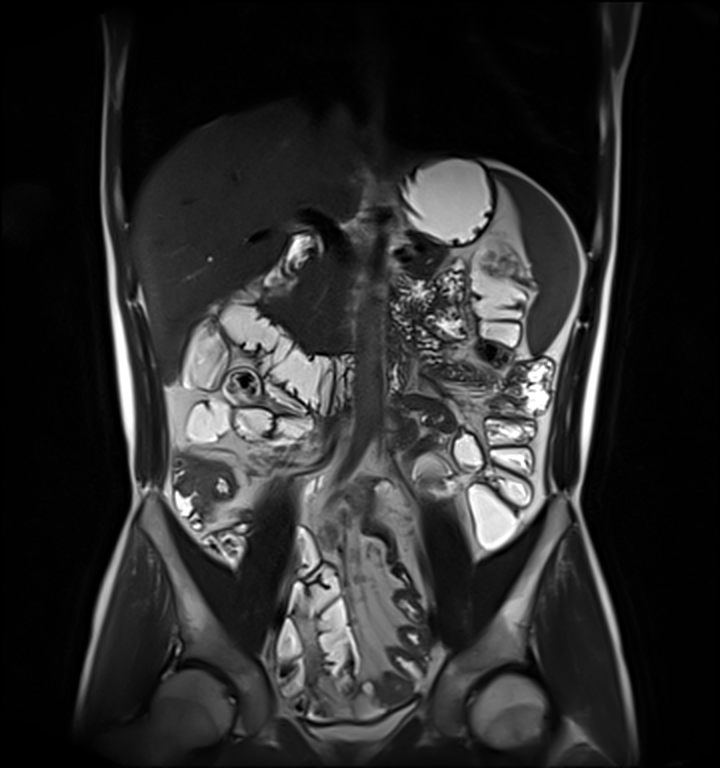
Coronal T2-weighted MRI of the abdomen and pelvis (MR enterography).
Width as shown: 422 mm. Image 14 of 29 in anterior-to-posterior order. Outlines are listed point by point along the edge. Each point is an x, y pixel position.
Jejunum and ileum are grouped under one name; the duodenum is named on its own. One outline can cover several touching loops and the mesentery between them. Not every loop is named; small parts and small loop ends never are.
Stomach and bowel:
- Stomach: outline (446, 154) (477, 158) (491, 170) (497, 186) (495, 215) (485, 233) (467, 247) (444, 247) (412, 231) (398, 199) (398, 184) (408, 170) (428, 158)
- Duodenum: outline (298, 230) (309, 230) (315, 236) (317, 253) (291, 281) (270, 291) (263, 298) (261, 309) (304, 350) (351, 352) (355, 356) (351, 401) (331, 417) (312, 413) (295, 397) (268, 385) (258, 375) (254, 360) (226, 339) (216, 319) (228, 296) (261, 276) (280, 257) (290, 234); outline (400, 272) (423, 276) (429, 281) (423, 295) (415, 300) (415, 307) (390, 315) (386, 304) (392, 282)
- Small intestine: outline (234, 368) (255, 370) (268, 386) (279, 388) (309, 410) (315, 416) (313, 433) (283, 453) (268, 453) (233, 431) (209, 445) (192, 443) (184, 433) (192, 406) (215, 396) (228, 370); outline (200, 458) (225, 462) (233, 470) (239, 486) (233, 499) (214, 503) (204, 493) (206, 476); outline (238, 520) (249, 524) (247, 543) (241, 559) (235, 565) (228, 565) (206, 551) (202, 538) (208, 532) (231, 526); outline (298, 526) (311, 530) (323, 559) (337, 568) (361, 654) (357, 677) (379, 680) (386, 672) (395, 672) (415, 684) (411, 695) (379, 721) (310, 723) (278, 691) (272, 648) (286, 615) (290, 584) (296, 577) (294, 532), excluding the area inside outline (296, 618) (313, 620) (315, 645) (319, 650) (319, 663) (315, 669) (312, 669) (306, 661) (304, 642) (302, 641); outline (374, 476) (393, 476) (395, 478) (380, 479) (375, 484) (373, 488) (375, 490) (375, 499) (373, 500) (371, 513) (376, 520) (387, 524) (387, 527) (391, 530) (395, 540) (397, 559) (409, 572) (409, 583) (417, 591) (412, 591) (409, 587) (406, 587) (405, 583) (398, 581) (390, 573) (388, 569) (388, 544) (362, 531) (362, 520) (366, 517) (366, 496) (356, 482) (366, 478) (373, 478); outline (454, 260) (467, 266) (471, 331) (467, 341) (456, 345) (449, 357) (467, 360) (496, 376) (503, 374) (512, 362) (524, 358) (547, 356) (555, 362) (551, 403) (537, 418) (537, 435) (531, 442) (535, 454) (529, 476) (533, 495) (525, 507) (512, 503) (482, 477) (488, 461) (482, 420) (496, 393) (493, 387) (457, 383) (445, 386) (445, 401) (463, 428) (441, 450) (455, 470) (453, 495) (436, 499) (416, 487) (408, 473) (406, 450) (396, 439) (398, 422) (388, 391) (388, 370) (398, 345) (394, 324) (416, 307) (428, 289) (430, 276), excluding the area inside outline (412, 358) (417, 362) (419, 377) (435, 388) (435, 395) (404, 393) (408, 362)
- Cecum: outline (180, 450) (191, 452) (203, 462) (203, 493) (215, 510) (213, 521) (199, 531) (190, 529) (188, 520) (172, 501) (172, 462)
- Transverse colon: outline (212, 324) (223, 332) (231, 348) (227, 373) (215, 391) (188, 389) (182, 385) (182, 358) (186, 344)
- Descending colon: outline (460, 430) (469, 430) (485, 452) (485, 465) (479, 473) (460, 471) (450, 457) (450, 444); outline (476, 478) (495, 488) (521, 512) (521, 523) (515, 535) (493, 551) (482, 549) (472, 531) (466, 488); outline (478, 250) (495, 256) (501, 271) (515, 278) (527, 292) (521, 341) (511, 363) (501, 369) (482, 363) (474, 353) (476, 332) (470, 311) (468, 266)
- Sigmoid colon: outline (408, 624) (419, 626) (425, 636) (429, 671) (427, 677) (417, 683) (400, 677) (390, 665) (390, 656) (382, 649) (395, 642) (398, 630); outline (402, 586) (421, 598) (423, 613) (419, 619) (408, 619) (392, 603) (394, 590)